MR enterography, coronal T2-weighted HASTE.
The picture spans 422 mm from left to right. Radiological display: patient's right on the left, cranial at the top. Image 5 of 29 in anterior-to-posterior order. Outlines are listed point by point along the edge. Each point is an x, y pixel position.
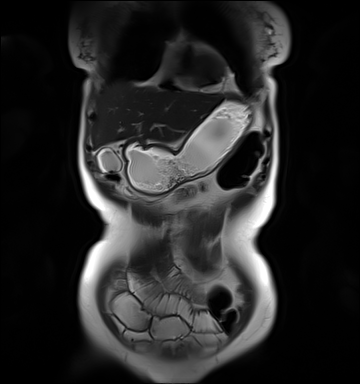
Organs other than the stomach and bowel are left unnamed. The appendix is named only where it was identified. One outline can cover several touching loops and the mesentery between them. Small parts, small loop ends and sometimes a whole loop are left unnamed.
This slice shows the stomach on both sides of the midline, the small bowel on both sides of the midline, the transverse colon on both sides of the midline and the sigmoid colon to the left of the midline.
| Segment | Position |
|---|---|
| stomach | outline 225,99 239,99 247,103 254,112 255,119 214,171 200,179 181,183 173,190 161,196 147,196 140,191 134,190 128,184 124,172 125,162 122,153 122,146 127,140 141,138 145,143 162,143 175,150 187,134 209,111 |
| small bowel | outline 166,234 170,237 173,260 176,266 187,276 186,280 205,299 204,305 198,307 211,313 212,318 228,337 226,342 221,343 218,349 208,355 200,353 200,350 203,346 189,342 181,346 170,347 168,343 164,345 161,340 158,340 157,344 151,349 135,351 132,341 127,339 112,322 111,315 113,312 110,302 117,289 127,285 126,272 132,271 141,276 147,276 151,279 153,285 159,285 164,291 168,291 168,285 163,280 161,274 161,258 159,259 159,255 162,255 163,237 |
| transverse colon | outline 105,146 112,148 122,162 121,169 118,172 121,176 119,183 117,183 115,180 106,179 105,174 100,170 97,164 95,156 97,152; outline 189,186 193,186 194,187 195,189 195,193 194,194 190,194 188,196 177,196 176,195 176,192 179,188 187,188; outline 253,131 258,131 260,134 264,152 258,157 256,168 248,175 249,182 247,186 226,190 217,183 216,174 229,156 233,154 246,134 |
| sigmoid colon | outline 216,285 224,286 230,291 231,304 237,312 237,319 230,329 230,332 227,333 213,318 206,301 209,291 |